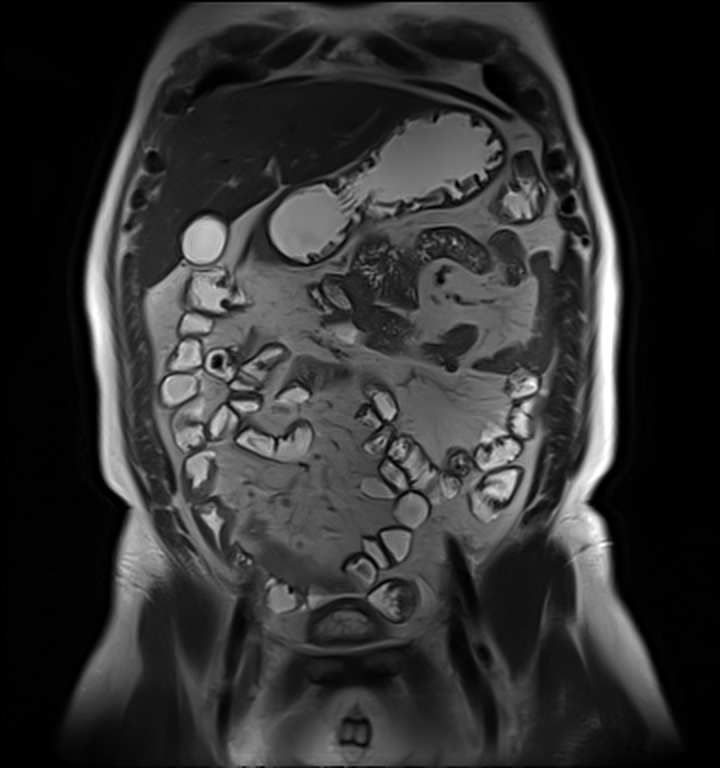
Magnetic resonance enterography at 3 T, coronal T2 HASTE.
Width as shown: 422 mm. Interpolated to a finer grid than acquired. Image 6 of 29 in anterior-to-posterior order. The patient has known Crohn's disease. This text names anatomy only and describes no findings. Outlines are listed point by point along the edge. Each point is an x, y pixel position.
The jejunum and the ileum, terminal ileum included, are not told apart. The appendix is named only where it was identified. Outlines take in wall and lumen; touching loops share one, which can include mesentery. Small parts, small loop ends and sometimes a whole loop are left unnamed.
The slice passes through the stomach on both sides, the jejunum/ileum on both sides, the transverse colon on both sides and the sigmoid colon.
Stomach: outline 438,106 465,106 487,116 509,144 505,165 481,195 463,205 366,219 333,259 319,265 298,269 258,255 256,220 280,194 297,188 304,180 327,178 353,168 402,120.
Jejunum/ileum, 4 separate parts: outline 182,310 184,316 190,310 213,314 215,327 201,344 204,356 218,344 237,346 252,326 257,330 254,352 264,342 287,346 293,352 291,359 265,376 261,390 263,407 249,419 266,432 279,434 296,418 305,416 319,432 313,445 293,465 248,455 235,441 211,446 219,454 213,487 235,518 227,543 241,544 257,556 259,569 255,577 232,571 202,541 184,489 182,466 186,454 172,439 172,412 162,409 156,401 156,386 176,345, not counting the area inside outline 204,372 210,378 223,382 227,386 225,401 216,405 205,421 204,392 206,391 206,376; outline 434,226 455,226 478,238 509,228 521,236 528,258 542,248 551,254 551,265 561,286 561,317 551,365 541,374 545,377 535,398 529,445 519,450 513,467 470,469 465,489 451,503 439,506 435,521 413,534 405,561 380,571 369,587 355,584 356,588 373,590 373,597 342,597 326,601 313,611 274,613 262,593 262,580 270,575 262,565 262,546 246,533 254,516 263,518 263,535 268,540 325,570 328,580 343,582 350,578 340,573 342,558 348,552 357,552 360,536 373,536 382,527 386,512 392,509 387,499 364,499 356,491 364,476 378,473 380,463 377,453 360,449 372,430 354,415 364,405 362,392 370,378 383,380 401,404 395,433 413,436 432,456 441,456 448,446 477,448 482,424 508,429 506,412 514,407 514,402 504,393 504,372 478,371 470,365 470,356 493,350 508,340 526,339 540,289 535,275 526,273 521,281 510,283 499,265 489,275 478,275 451,261 426,263 415,282 421,290 421,311 407,316 417,326 405,340 411,353 388,351 389,357 364,349 361,337 347,345 336,343 320,327 324,314 310,305 310,280 330,272 347,274 346,252 368,232 377,232 384,238 387,232 389,241 397,242 411,240 420,230, not counting the area inside outline 298,574 301,574 302,576 305,576 307,579 304,579 303,581 300,581 297,584 297,587 296,587 295,585 292,585 292,582 295,582 298,579; outline 304,354 324,366 351,366 351,375 343,383 326,385 301,403 280,405 274,394 284,385 294,358 301,358; outline 466,322 477,328 477,341 459,354 459,367 455,373 450,373 435,361 426,361 421,355 418,357 422,344 437,342 442,334.
The transverse colon lies in 2 separate regions: outline 218,262 225,264 230,280 247,290 253,307 225,317 214,317 211,311 201,309 184,313 178,301 178,288 184,278 196,268 215,268; outline 518,152 535,158 547,184 547,195 537,219 525,225 510,225 494,219 488,213 488,204 512,177 512,156.
Sigmoid colon, 2 separate parts: outline 418,574 435,590 435,601 413,621 390,623 366,603 366,598 376,595 370,589 372,584 394,576 415,578; outline 514,466 523,466 523,477 513,505 491,521 474,521 464,507 464,494 480,474 488,473 486,470.